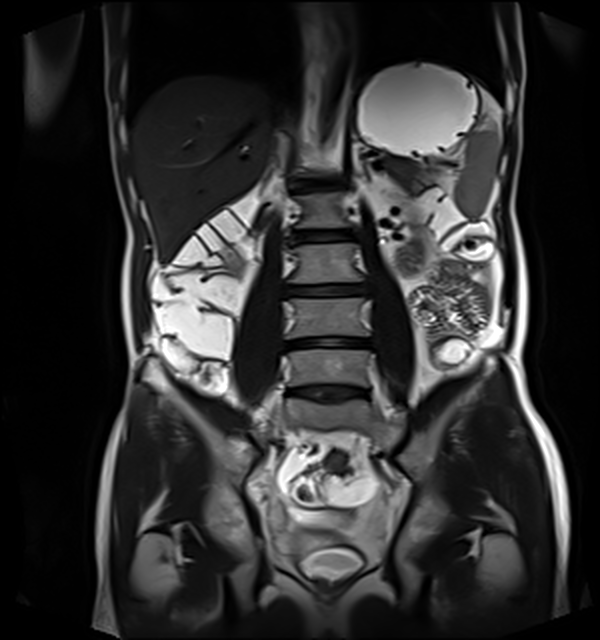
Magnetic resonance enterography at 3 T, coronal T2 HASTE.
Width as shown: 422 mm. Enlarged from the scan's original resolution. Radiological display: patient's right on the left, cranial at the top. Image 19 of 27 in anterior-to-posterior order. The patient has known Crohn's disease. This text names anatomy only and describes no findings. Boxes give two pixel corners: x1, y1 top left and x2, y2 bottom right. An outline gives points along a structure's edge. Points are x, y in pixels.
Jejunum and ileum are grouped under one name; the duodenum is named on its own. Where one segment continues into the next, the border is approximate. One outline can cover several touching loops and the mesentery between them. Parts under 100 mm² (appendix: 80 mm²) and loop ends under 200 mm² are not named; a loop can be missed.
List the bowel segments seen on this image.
The slice passes through the stomach on the patient's left, the small intestine on both sides of the midline, the cecum on the patient's right, the ascending colon on the patient's right, the descending colon on the patient's left, the sigmoid colon and the rectum.
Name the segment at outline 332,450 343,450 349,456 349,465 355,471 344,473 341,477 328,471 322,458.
Sigmoid colon.
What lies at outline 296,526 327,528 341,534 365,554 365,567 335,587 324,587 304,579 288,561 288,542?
Rectum.
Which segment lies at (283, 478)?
Small intestine.
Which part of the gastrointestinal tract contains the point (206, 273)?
Ascending colon.
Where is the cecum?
Outline 212,310 227,310 237,320 231,359 227,363 219,359 202,359 191,373 174,371 160,355 160,340 202,312.
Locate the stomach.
Box x1=352 y1=60 x2=481 y2=159.